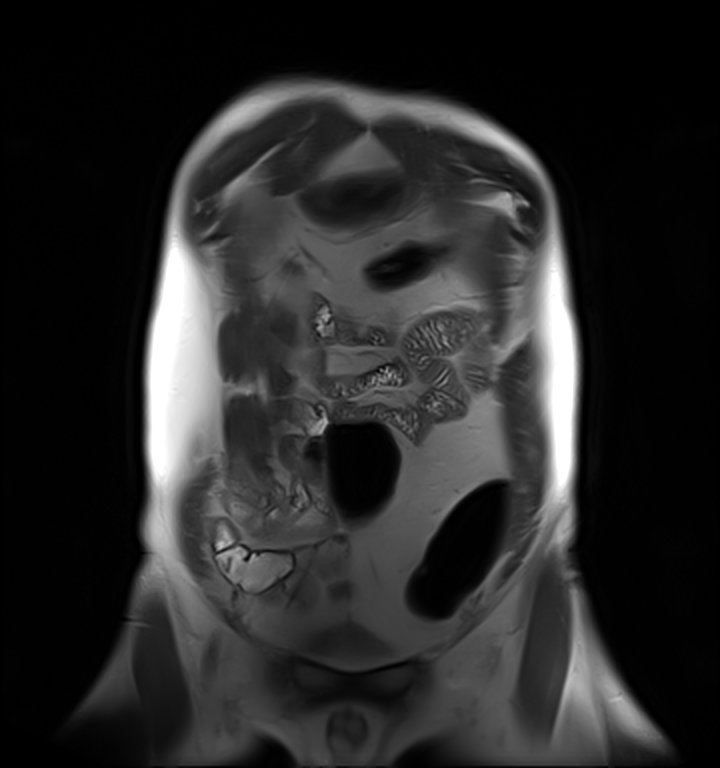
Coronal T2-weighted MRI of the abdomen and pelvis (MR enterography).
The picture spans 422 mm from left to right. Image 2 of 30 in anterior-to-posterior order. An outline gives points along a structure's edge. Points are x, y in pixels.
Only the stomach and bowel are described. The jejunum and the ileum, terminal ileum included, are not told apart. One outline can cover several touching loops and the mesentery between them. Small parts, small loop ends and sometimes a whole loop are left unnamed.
Seen on this image: the stomach, the small intestine on both sides of the midline, the transverse colon, the descending colon on the patient's left and the sigmoid colon.
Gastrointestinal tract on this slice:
- Stomach: outline (360, 174) (383, 174) (399, 182) (401, 201) (393, 213) (349, 227) (322, 225) (304, 213) (300, 205) (302, 194) (316, 186)
- Small intestine: outline (218, 518) (227, 518) (237, 528) (239, 541) (252, 550) (305, 548) (299, 556) (295, 589) (291, 593) (272, 591) (256, 595) (232, 585) (218, 571) (210, 547) (212, 526); outline (266, 472) (284, 488) (290, 485) (292, 478) (303, 478) (311, 497) (325, 504) (333, 521) (321, 507) (312, 503) (301, 515) (282, 521) (273, 531) (266, 533) (262, 529) (260, 512) (246, 503) (256, 490) (266, 485); outline (460, 308) (477, 316) (479, 339) (447, 359) (456, 370) (464, 362) (479, 362) (489, 374) (487, 387) (471, 394) (463, 417) (434, 423) (423, 439) (414, 443) (391, 423) (358, 413) (325, 428) (319, 467) (314, 467) (301, 449) (291, 458) (299, 473) (286, 467) (280, 457) (282, 438) (297, 434) (298, 426) (285, 419) (274, 419) (272, 404) (276, 398) (327, 402) (314, 383) (318, 372) (328, 376) (367, 372) (400, 355) (402, 334) (422, 316), excluding the area inside outline (414, 376) (425, 384) (425, 389) (413, 403) (401, 407) (392, 407) (379, 401) (362, 403) (364, 396) (387, 394) (396, 388) (407, 386); outline (314, 296) (323, 296) (338, 316) (351, 318) (362, 326) (379, 326) (393, 332) (395, 343) (389, 347) (372, 347) (316, 341) (310, 327)
- Transverse colon: outline (406, 240) (443, 244) (447, 246) (447, 255) (421, 281) (395, 291) (372, 289) (362, 275) (362, 268) (372, 258)
- Descending colon: outline (490, 478) (507, 480) (513, 486) (497, 559) (449, 619) (428, 621) (414, 615) (404, 601) (410, 574) (422, 561) (428, 542) (450, 510)
- Sigmoid colon: outline (352, 418) (371, 418) (385, 424) (401, 454) (389, 503) (363, 523) (344, 521) (328, 493) (324, 432) (330, 424)